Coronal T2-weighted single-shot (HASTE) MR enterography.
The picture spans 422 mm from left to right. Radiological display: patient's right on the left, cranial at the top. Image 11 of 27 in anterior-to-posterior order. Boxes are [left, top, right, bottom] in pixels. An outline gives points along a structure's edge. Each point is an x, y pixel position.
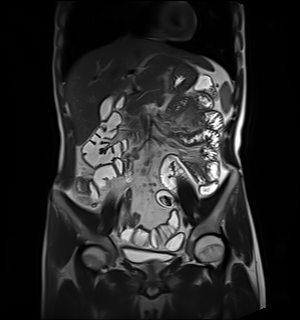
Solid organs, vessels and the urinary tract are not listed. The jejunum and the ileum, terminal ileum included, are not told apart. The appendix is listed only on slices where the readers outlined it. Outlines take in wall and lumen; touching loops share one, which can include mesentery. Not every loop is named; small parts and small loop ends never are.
Seen on this image: the stomach on the left side, the duodenum on the right side, the small intestine on both sides, the cecum on the right side, the transverse colon on both sides, the descending colon on the left side and the sigmoid colon on the left side.
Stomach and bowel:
- Stomach: box [173, 64, 195, 92]
- Duodenum: box [114, 93, 126, 109]; box [125, 131, 140, 142]
- Small intestine: outline 128,154 132,157 132,180 128,183 120,175 108,180 106,184 99,190 97,202 91,203 88,180 92,177 94,170 100,166 110,164 116,158 123,158; outline 126,187 129,187 132,193 129,213 132,214 135,212 138,213 140,215 140,219 137,224 141,225 148,230 156,227 159,224 164,223 169,217 169,213 173,208 177,210 179,218 179,227 174,234 170,236 164,242 162,247 141,248 134,245 129,241 124,241 120,238 120,232 127,215 127,211 120,200; outline 202,92 213,99 213,109 218,111 223,118 223,126 221,129 219,148 217,152 219,176 215,180 199,185 188,180 178,178 174,205 163,207 155,199 156,192 160,189 165,188 159,178 159,168 162,159 167,154 173,153 184,161 198,162 200,159 199,151 201,147 200,145 185,146 173,136 176,133 189,133 200,127 193,123 195,117 194,113 188,108 178,113 167,112 167,105 171,99 177,95 194,96
- Cecum: box [75, 177, 88, 194]
- Transverse colon: outline 113,111 119,112 122,116 122,119 118,126 116,135 109,141 109,144 112,145 118,141 125,139 127,140 128,147 120,157 116,157 109,163 93,168 82,159 81,148 94,133 99,124 105,120 108,115 111,114; box [193, 74, 211, 92]
- Descending colon: outline 216,180 217,181 217,186 212,192 208,194 201,194 199,192 200,186 209,184; outline 212,80 215,86 217,93 216,98 211,97 206,92 206,91 209,89 212,85
- Sigmoid colon: outline 178,232 184,233 184,241 182,247 177,251 167,250 164,245 165,242